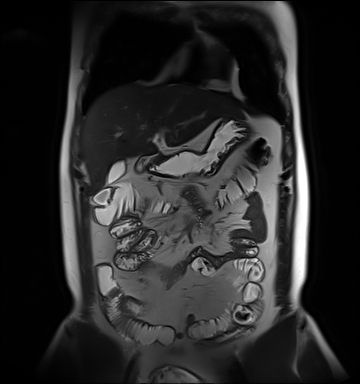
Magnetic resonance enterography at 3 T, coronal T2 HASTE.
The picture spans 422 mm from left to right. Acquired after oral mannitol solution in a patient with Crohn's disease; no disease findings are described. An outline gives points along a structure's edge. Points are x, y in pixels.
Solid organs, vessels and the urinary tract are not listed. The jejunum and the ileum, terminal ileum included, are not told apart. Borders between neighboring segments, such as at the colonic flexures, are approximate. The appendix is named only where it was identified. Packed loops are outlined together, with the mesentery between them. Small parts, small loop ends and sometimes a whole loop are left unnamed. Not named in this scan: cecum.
This slice shows the stomach on both sides, the small bowel on both sides, the ascending colon on the right side, the transverse colon on both sides and the sigmoid colon.
The stomach lies at outline 228,118 245,121 250,126 252,134 248,140 237,147 227,157 215,174 209,177 186,176 182,178 169,178 147,172 137,173 134,170 135,162 144,154 158,151 164,155 169,155 184,149 201,151 217,124.
The small bowel lies in 3 separate regions: outline 254,191 257,192 262,199 263,212 267,222 267,237 258,245 259,251 257,255 265,269 264,278 260,283 262,287 260,300 263,308 262,313 258,315 259,319 246,324 231,323 223,331 205,338 192,339 185,334 167,346 158,342 143,345 122,338 107,321 101,310 95,266 103,262 109,263 112,266 113,277 121,290 126,295 140,300 145,306 144,311 137,317 150,324 170,325 177,332 183,333 186,328 186,317 189,314 193,314 197,319 215,318 231,305 243,302 241,294 234,283 242,285 247,281 247,277 240,270 235,268 230,261 225,262 211,276 204,276 188,267 185,273 169,287 167,287 162,279 162,274 165,269 171,268 183,260 197,246 202,246 214,255 223,255 231,251 229,233 235,228 249,226 248,222 243,219 242,216 248,206 245,198; outline 141,199 149,200 148,207 141,218 142,224 154,229 159,238 152,248 153,256 148,265 133,271 121,270 113,263 113,256 116,250 115,240 109,234 108,229 121,217 134,211; outline 187,185 193,185 197,188 205,207 211,211 211,214 205,219 204,223 198,229 192,226 195,219 193,209 180,194 181,190.
Ascending colon: outline 113,185 114,190 110,197 107,224 103,226 98,224 92,218 91,209 94,206 92,197 102,188.
The transverse colon lies in 3 separate regions: outline 125,180 131,183 135,191 134,210 121,216 110,225 105,226 108,224 111,197 115,190 114,185; outline 159,200 169,203 169,209 165,214 154,213 152,211 153,205; outline 258,137 266,140 270,147 271,155 266,165 255,169 257,180 255,188 245,197 227,203 221,209 217,209 213,204 217,191 232,176 235,167 244,160 245,149.
Sigmoid colon: outline 232,325 256,325 252,327 253,329 249,333 229,339 218,345 207,347 195,346 195,344 199,340 206,340 214,336 221,335 226,331 232,330 235,327.